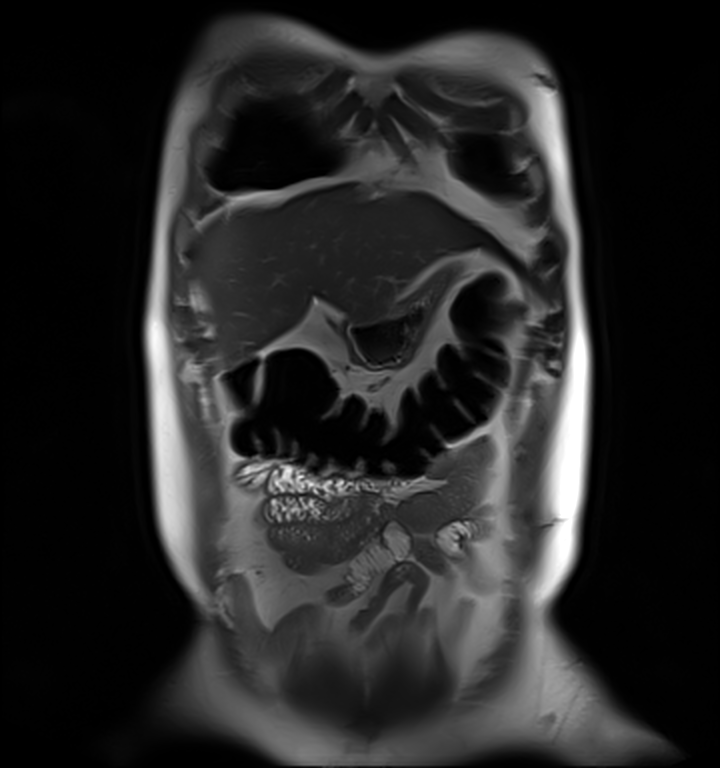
Bowel MRI (enterography), T2-weighted, coronal plane.
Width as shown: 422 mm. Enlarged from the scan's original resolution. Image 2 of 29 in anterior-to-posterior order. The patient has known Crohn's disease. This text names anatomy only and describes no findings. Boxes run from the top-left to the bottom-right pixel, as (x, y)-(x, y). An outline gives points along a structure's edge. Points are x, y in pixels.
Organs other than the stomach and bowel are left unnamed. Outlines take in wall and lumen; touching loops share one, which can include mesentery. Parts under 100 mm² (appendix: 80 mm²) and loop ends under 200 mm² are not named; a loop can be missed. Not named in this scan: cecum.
{"stomach": "outline (450, 262) (459, 262) (463, 273) (441, 300) (413, 359) (399, 369) (356, 365) (342, 337) (344, 320) (389, 314) (426, 278)", "small intestine": "outline (230, 574) (241, 574) (247, 580) (253, 611) (266, 630) (273, 630) (290, 612) (309, 608) (309, 613) (297, 622) (289, 641) (274, 641) (269, 635) (242, 627) (232, 617) (232, 598) (224, 585); outline (478, 440) (487, 446) (477, 504) (477, 511) (489, 522) (487, 535) (471, 544) (469, 561) (452, 563) (443, 575) (427, 572) (427, 591) (411, 613) (404, 609) (404, 592) (396, 591) (363, 629) (354, 629) (352, 620) (376, 595) (382, 576) (378, 575) (357, 599) (345, 605) (328, 603) (326, 592) (344, 579) (346, 564) (328, 565) (313, 575) (302, 575) (286, 567) (282, 556) (268, 543) (266, 528) (256, 521) (256, 510) (264, 494) (244, 491) (232, 481) (232, 470) (246, 458) (287, 460) (310, 472) (413, 480) (423, 476) (448, 446) (457, 450), not counting the area inside outline (420, 478) (439, 483) (429, 489) (420, 489) (419, 491) (412, 491) (407, 495) (402, 495) (402, 492) (414, 480) (419, 480)", "transverse colon": "outline (486, 270) (503, 272) (513, 295) (527, 306) (525, 319) (503, 338) (509, 352) (509, 381) (493, 417) (467, 437) (448, 445) (423, 475) (402, 479) (370, 477) (341, 469) (310, 471) (287, 459) (242, 457) (230, 447) (228, 430) (236, 410) (222, 387) (222, 374) (250, 356) (265, 356) (286, 346) (301, 346) (319, 354) (337, 380) (342, 398) (359, 394) (370, 408) (385, 410) (393, 426) (402, 392) (408, 386) (415, 388) (418, 380) (436, 365) (442, 344) (458, 343) (448, 317) (452, 300) (464, 284)"}